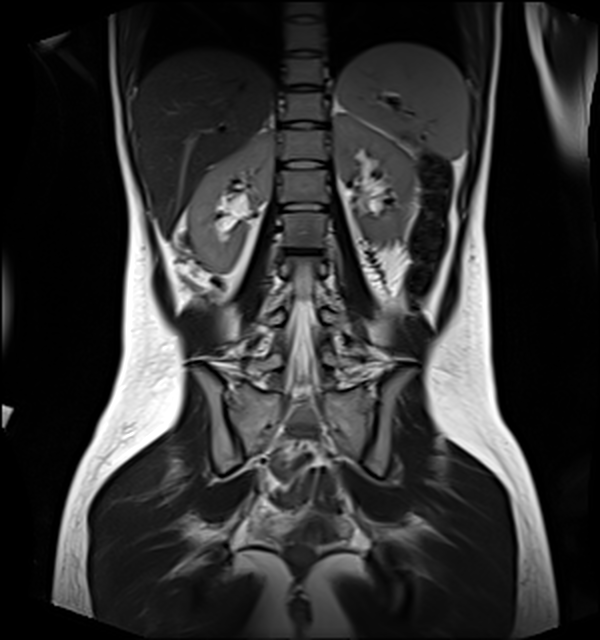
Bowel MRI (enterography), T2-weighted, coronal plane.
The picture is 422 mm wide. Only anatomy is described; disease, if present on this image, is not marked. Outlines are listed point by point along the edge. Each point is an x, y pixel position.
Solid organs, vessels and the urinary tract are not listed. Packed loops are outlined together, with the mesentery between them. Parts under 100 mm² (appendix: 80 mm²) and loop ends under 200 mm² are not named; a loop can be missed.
This slice shows the jejunum/ileum on the left side, the ascending colon on the right side, the descending colon on the left side, the sigmoid colon and the rectum.
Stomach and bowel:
- Jejunum/ileum: outline 358,238 372,246 376,242 403,244 409,263 405,266 405,281 397,288 395,299 378,295 364,277 362,264 356,259
- Ascending colon: outline 178,240 187,242 193,248 195,257 223,282 221,291 216,291 213,287 192,291 184,285 174,267 174,246
- Descending colon: outline 424,152 439,152 449,160 453,170 453,207 449,212 449,243 439,262 437,277 427,292 421,311 412,313 402,291 406,266 410,263 404,248 420,209 422,180 416,169 416,160
- Sigmoid colon: outline 274,448 283,450 281,461 284,464 291,462 298,452 309,450 311,463 296,471 289,481 278,481 270,473 270,456; outline 318,464 329,466 333,472 339,503 345,508 343,515 318,513 307,501 297,509 282,509 270,501 270,494 276,488 287,490 298,476 303,476 312,466
- Rectum: outline 290,544 303,544 311,550 311,561 303,569 295,563 288,563 282,557 282,552